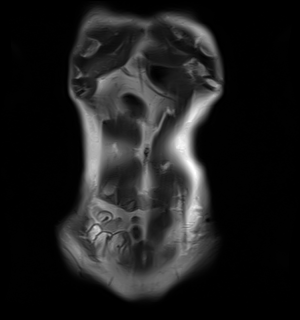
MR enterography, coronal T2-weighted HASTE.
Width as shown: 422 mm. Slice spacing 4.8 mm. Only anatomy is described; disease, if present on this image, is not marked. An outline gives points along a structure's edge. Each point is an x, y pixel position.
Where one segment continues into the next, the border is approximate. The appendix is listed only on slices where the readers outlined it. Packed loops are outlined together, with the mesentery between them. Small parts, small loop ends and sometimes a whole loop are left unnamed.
{"stomach": "outline (151, 64) (172, 68) (175, 70) (175, 73) (178, 76) (182, 70) (184, 70) (190, 76) (190, 80) (181, 87) (177, 94) (173, 94) (155, 85) (151, 81) (146, 72) (146, 66)", "small intestine": "outline (94, 208) (110, 212) (114, 219) (119, 217) (127, 225) (125, 230) (128, 233) (130, 241) (122, 253) (111, 253) (102, 247) (95, 248) (87, 240) (83, 228) (87, 219) (93, 216) (92, 213); outline (101, 190) (106, 195) (113, 194) (115, 199) (127, 195) (134, 197) (142, 197) (144, 200) (144, 207) (135, 209) (132, 211) (127, 211) (114, 203) (100, 198) (98, 196) (98, 193)", "transverse colon": "outline (125, 93) (132, 93) (144, 102) (146, 106) (146, 113) (143, 117) (135, 117) (130, 115) (129, 110) (121, 99) (121, 97)", "sigmoid colon": "outline (134, 226) (138, 226) (141, 230) (141, 234) (138, 238) (135, 238) (131, 232) (131, 229); outline (168, 247) (170, 247) (174, 250) (174, 253) (172, 257) (169, 259) (167, 259) (163, 255) (165, 249)"}